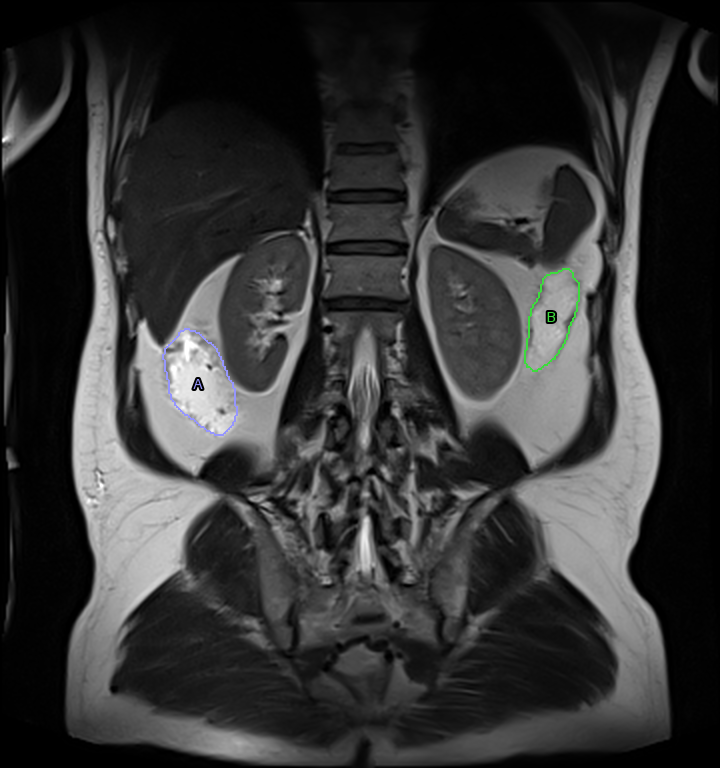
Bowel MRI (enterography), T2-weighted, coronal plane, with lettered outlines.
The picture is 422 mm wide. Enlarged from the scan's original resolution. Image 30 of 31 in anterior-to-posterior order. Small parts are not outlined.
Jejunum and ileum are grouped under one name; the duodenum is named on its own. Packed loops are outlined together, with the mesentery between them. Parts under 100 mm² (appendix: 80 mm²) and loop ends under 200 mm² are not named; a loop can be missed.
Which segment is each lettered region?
A: ascending colon
B: descending colon